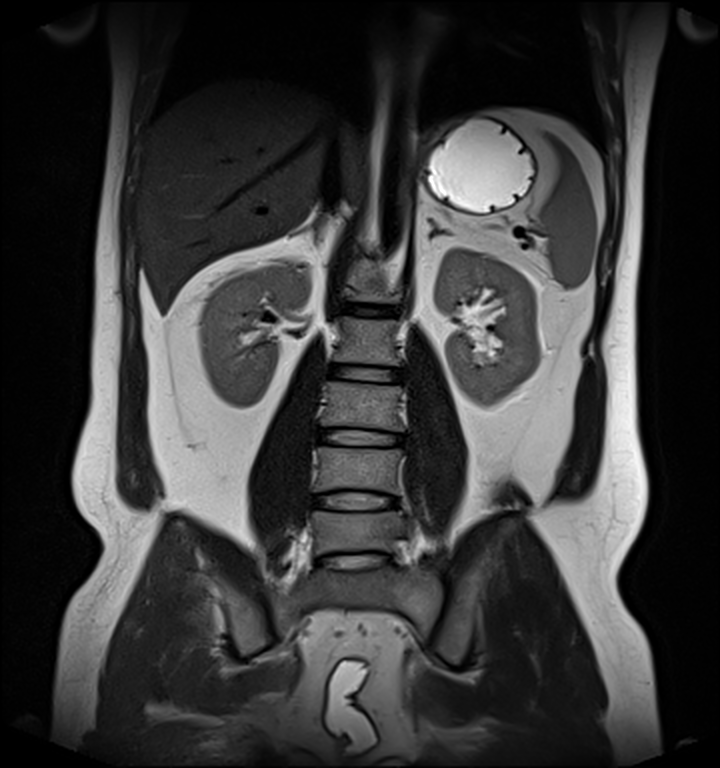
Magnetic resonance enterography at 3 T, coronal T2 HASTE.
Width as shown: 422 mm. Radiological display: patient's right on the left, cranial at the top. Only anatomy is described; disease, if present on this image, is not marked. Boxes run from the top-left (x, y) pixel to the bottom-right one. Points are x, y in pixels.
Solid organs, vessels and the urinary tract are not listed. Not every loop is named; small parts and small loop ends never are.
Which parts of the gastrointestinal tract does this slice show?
Seen on this image: the stomach on the left side, the sigmoid colon and the rectum.
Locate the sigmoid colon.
Box (330, 656) to (369, 685).
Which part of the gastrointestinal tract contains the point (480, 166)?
Stomach.
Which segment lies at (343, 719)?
Rectum.